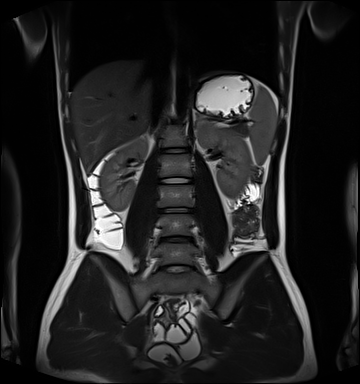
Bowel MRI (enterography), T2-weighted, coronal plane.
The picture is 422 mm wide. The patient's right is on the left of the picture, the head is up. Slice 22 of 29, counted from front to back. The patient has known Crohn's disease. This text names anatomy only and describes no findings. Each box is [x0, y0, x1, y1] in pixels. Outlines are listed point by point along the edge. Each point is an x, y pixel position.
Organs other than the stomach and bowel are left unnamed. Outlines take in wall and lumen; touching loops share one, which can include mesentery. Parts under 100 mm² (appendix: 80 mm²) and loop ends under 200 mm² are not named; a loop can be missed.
Stomach and bowel:
- Stomach: box [194, 73, 254, 119]
- Small intestine: outline 180,298 185,298 198,310 196,335 191,334 184,341 178,343 169,341 154,342 152,340 152,325 156,307 163,304 166,309 165,315 169,316 171,321 176,325 179,318 175,314 174,308 181,301; box [227, 183, 261, 237]
- Ascending colon: outline 105,157 107,158 100,170 99,190 106,204 120,217 123,225 124,241 121,249 118,251 110,250 96,242 93,236 93,214 86,179 101,159
- Descending colon: box [229, 235, 257, 252]; box [250, 167, 263, 183]
- Sigmoid colon: outline 174,298 180,299 180,301 173,308 174,314 178,318 176,320 176,324 172,321 167,312 167,309 164,306 165,300
- Rectum: box [146, 335, 202, 368]